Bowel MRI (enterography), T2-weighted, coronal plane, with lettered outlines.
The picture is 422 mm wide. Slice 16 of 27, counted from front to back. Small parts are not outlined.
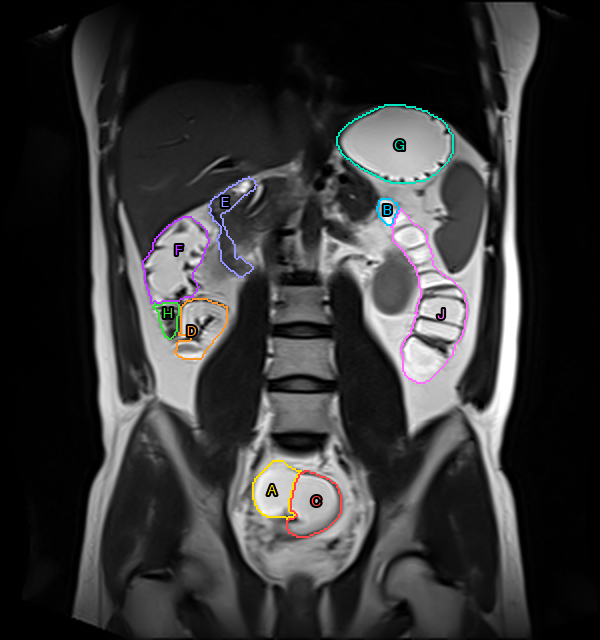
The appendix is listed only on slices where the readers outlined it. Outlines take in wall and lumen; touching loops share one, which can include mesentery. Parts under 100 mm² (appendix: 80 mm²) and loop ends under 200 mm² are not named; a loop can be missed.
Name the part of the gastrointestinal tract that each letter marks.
A: sigmoid colon
B: transverse colon
C: rectum
D: small bowel
E: duodenum
F: ascending colon
G: stomach
H: cecum
J: descending colon